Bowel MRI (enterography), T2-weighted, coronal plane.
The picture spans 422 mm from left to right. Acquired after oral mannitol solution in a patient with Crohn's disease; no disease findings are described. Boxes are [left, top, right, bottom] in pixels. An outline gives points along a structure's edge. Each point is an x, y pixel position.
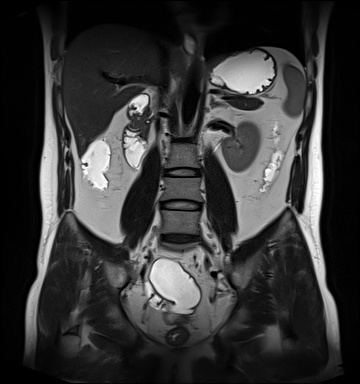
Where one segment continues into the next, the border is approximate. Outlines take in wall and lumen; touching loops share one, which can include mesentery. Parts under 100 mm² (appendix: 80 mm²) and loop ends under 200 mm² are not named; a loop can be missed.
The slice passes through the stomach to the left of the midline, the duodenum to the right of the midline, the small bowel to the right of the midline, the ascending colon to the right of the midline, the descending colon to the left of the midline, the sigmoid colon and the rectum.
Stomach and bowel:
- Stomach: box [209, 48, 276, 94]
- Duodenum: box [122, 93, 150, 168]
- Small bowel: outline 146,281 148,281 153,290 163,299 163,309 156,310 149,305 148,299 144,292 144,283
- Ascending colon: box [79, 138, 111, 191]
- Descending colon: outline 275,121 278,123 279,127 280,142 278,145 285,152 285,154 276,178 266,192 261,193 259,188 263,183 263,170 267,165 275,147 271,138 271,128
- Sigmoid colon: outline 161,256 177,260 194,278 181,285 167,300 154,290 148,279 152,263
- Rectum: outline 191,279 194,279 200,287 201,299 195,311 189,316 188,321 182,324 189,332 187,340 181,345 170,345 165,339 165,335 176,325 166,323 163,313 168,309 168,300 181,286